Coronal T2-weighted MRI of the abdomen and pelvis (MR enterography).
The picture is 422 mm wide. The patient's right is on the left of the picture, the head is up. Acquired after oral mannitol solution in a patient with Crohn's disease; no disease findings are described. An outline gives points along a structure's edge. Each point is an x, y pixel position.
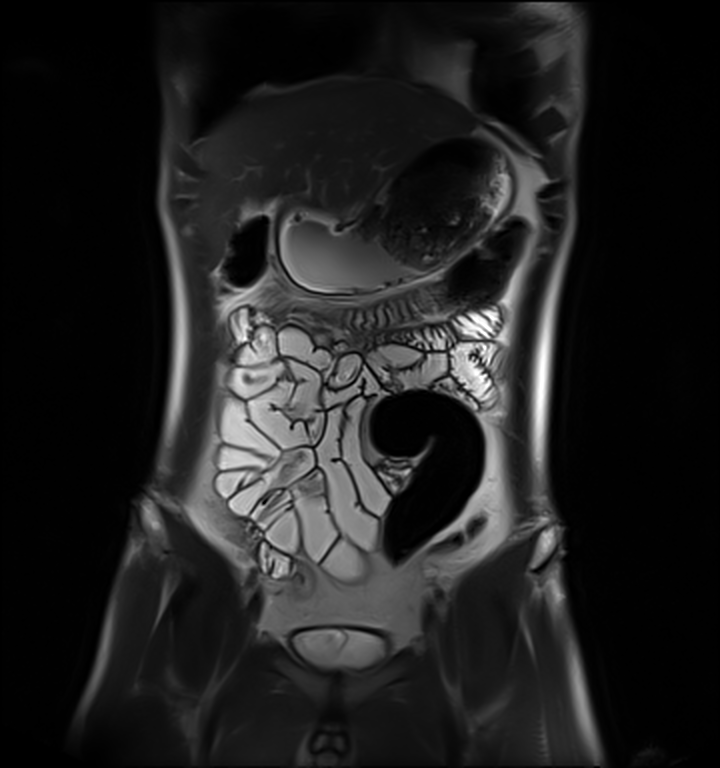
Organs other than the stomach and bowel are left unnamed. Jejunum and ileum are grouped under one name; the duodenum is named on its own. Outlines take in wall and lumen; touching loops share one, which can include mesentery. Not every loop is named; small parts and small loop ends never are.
The stomach occupies outline (454, 134) (487, 138) (507, 154) (515, 170) (517, 191) (513, 205) (485, 237) (423, 277) (365, 295) (316, 295) (296, 287) (284, 275) (274, 245) (276, 214) (284, 202) (299, 198) (325, 206) (344, 220) (353, 220) (420, 146).
The small intestine lies at outline (440, 276) (447, 291) (466, 310) (499, 306) (503, 312) (503, 327) (497, 334) (503, 357) (493, 374) (497, 401) (491, 409) (476, 409) (463, 393) (435, 387) (388, 393) (376, 399) (361, 426) (363, 455) (372, 464) (380, 458) (409, 460) (413, 464) (409, 481) (387, 506) (381, 522) (381, 541) (369, 554) (369, 575) (355, 585) (340, 583) (298, 555) (313, 572) (315, 589) (309, 597) (296, 599) (285, 581) (264, 575) (252, 552) (228, 537) (232, 516) (212, 487) (216, 473) (214, 454) (220, 443) (216, 420) (226, 395) (226, 374) (234, 347) (226, 331) (228, 314) (249, 304) (250, 292) (264, 284) (271, 286) (276, 280) (300, 294) (319, 296) (332, 306) (357, 308) (419, 288).
The transverse colon appears in 2 parts: outline (256, 214) (267, 220) (265, 271) (251, 287) (226, 291) (220, 285) (220, 272) (230, 255) (236, 228) (242, 220); outline (508, 216) (523, 216) (529, 222) (529, 235) (509, 285) (495, 303) (466, 309) (448, 291) (442, 274).
Sigmoid colon: outline (410, 390) (451, 398) (473, 414) (485, 440) (485, 467) (481, 483) (461, 515) (429, 540) (433, 542) (457, 530) (459, 537) (469, 543) (455, 553) (440, 551) (427, 563) (420, 559) (420, 552) (426, 547) (422, 545) (405, 563) (392, 565) (382, 553) (384, 520) (392, 500) (408, 485) (426, 450) (407, 459) (384, 457) (370, 443) (368, 414) (382, 398).